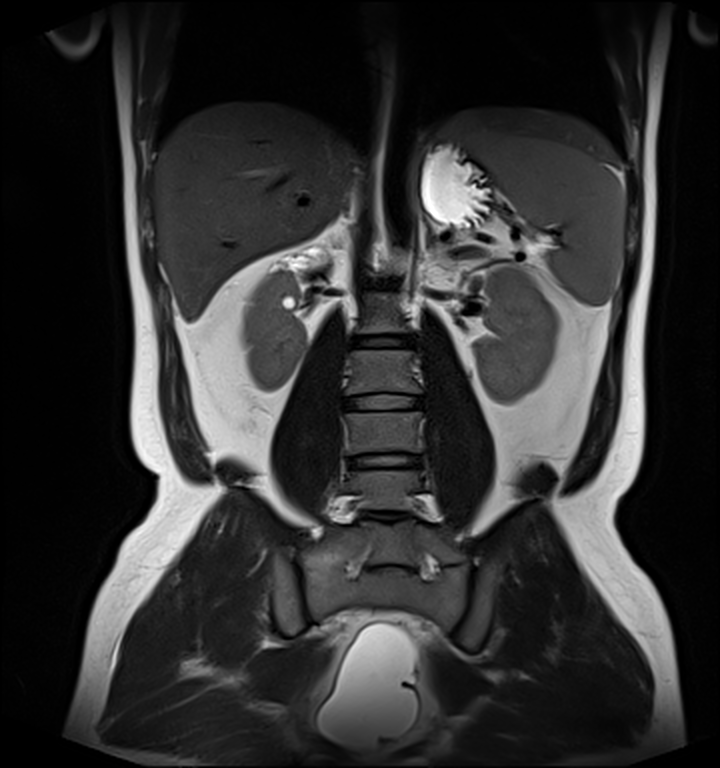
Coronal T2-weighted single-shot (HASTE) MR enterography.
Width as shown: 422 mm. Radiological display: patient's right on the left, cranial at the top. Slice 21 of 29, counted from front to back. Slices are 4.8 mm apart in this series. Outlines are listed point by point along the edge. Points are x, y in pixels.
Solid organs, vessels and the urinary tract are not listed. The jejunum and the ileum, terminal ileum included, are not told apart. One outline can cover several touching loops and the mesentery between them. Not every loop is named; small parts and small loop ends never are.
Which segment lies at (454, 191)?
Stomach.
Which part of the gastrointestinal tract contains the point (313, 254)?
Duodenum.
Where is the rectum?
Outline (354, 638) (366, 650) (375, 652) (400, 682) (415, 686) (421, 700) (417, 723) (401, 739) (373, 755) (358, 755) (326, 741) (314, 725) (316, 710) (328, 695) (340, 660).
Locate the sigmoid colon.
Outline (376, 620) (401, 624) (421, 648) (425, 667) (419, 681) (400, 681) (379, 653) (366, 649) (354, 637) (364, 624).
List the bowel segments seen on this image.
The slice passes through the stomach on the left side, the duodenum on the right side, the sigmoid colon and the rectum.